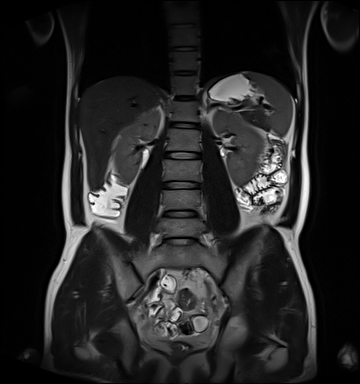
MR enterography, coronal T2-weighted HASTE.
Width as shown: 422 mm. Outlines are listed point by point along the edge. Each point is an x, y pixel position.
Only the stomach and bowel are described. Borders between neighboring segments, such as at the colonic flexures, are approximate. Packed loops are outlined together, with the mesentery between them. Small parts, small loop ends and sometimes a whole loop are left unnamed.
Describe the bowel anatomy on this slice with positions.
The slice passes through the stomach on the left side, the small bowel on both sides, the ascending colon on the right side, the descending colon on the left side, the sigmoid colon and the rectum.
The stomach is seen at outline 234,73 244,74 255,87 257,96 232,104 212,100 208,96 208,89 219,79.
The small bowel lies in 2 separate regions: outline 165,274 169,274 175,278 176,287 170,297 183,311 183,314 190,316 201,314 206,316 208,325 203,331 167,337 161,335 155,329 154,321 148,315 145,297; outline 274,145 279,149 281,162 287,175 282,198 279,196 275,202 263,207 255,207 248,212 236,200 235,189 245,184 258,171 264,153 269,146.
Ascending colon: outline 111,170 117,175 120,182 128,188 128,194 121,205 119,216 113,221 105,221 91,212 87,194 92,190 97,190.
The descending colon appears in 2 parts: outline 279,197 281,197 282,199 280,204 277,206 276,210 273,213 267,214 266,215 260,215 259,214 259,212 262,209 262,208 263,208 265,206 268,206 275,203; outline 270,131 279,136 287,144 285,162 283,162 281,147 277,143 269,143 267,139 267,133.
The sigmoid colon occupies outline 183,288 189,289 195,296 196,305 194,308 185,310 179,306 177,302 177,294.
The rectum lies at outline 172,341 183,341 191,345 192,347 185,354 176,356 173,354 170,347 170,343.